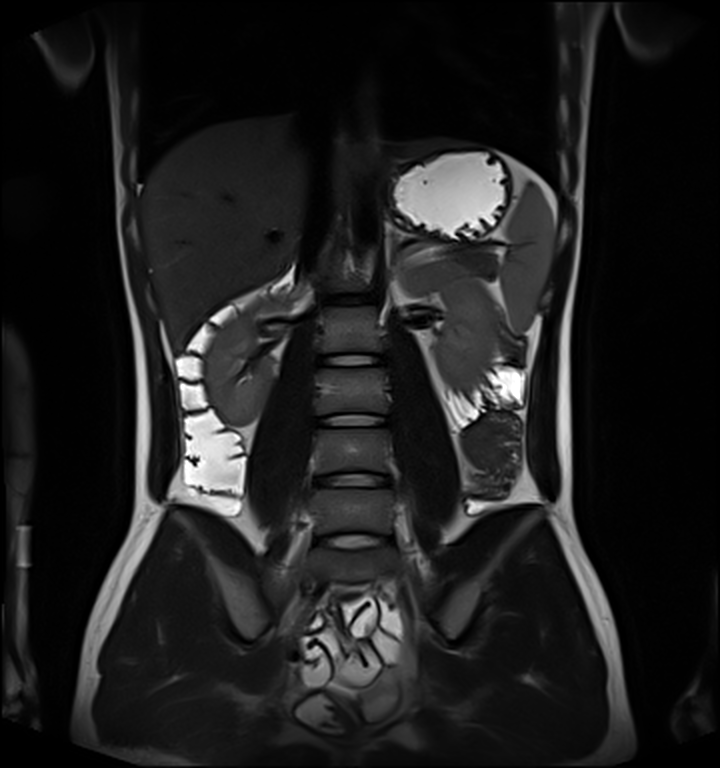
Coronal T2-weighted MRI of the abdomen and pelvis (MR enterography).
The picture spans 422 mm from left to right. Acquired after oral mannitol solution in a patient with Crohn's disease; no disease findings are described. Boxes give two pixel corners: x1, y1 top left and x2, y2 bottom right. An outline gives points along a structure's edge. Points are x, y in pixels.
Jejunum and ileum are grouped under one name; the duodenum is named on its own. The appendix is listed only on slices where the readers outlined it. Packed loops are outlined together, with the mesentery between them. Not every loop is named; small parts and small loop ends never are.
The slice passes through the stomach to the left of the midline, the duodenum to the right of the midline, the small bowel, the ascending colon to the right of the midline, the descending colon to the left of the midline, the sigmoid colon and the rectum.
The stomach is seen at box x1=388 y1=148 x2=513 y2=241.
Duodenum: box x1=264 y1=262 x2=299 y2=297.
Small bowel, 2 separate parts: box x1=298 y1=592 x2=405 y2=697; box x1=444 y1=362 x2=525 y2=487.
The ascending colon lies at outline 228,304 237,309 217,328 203,356 203,373 211,405 230,428 243,436 247,452 245,497 237,517 222,517 201,497 192,495 182,481 182,422 172,367 172,360 184,351 198,326.
The descending colon lies in 2 separate regions: outline 508,476 515,476 515,481 507,499 498,501 466,493 476,486 497,486; outline 496,318 514,336 527,338 525,369 515,361 506,363 502,355 502,336 494,327.
The sigmoid colon lies in 2 separate regions: outline 348,592 363,592 361,595 352,595 347,599 340,599 337,604 341,608 343,623 353,636 353,641 348,639 337,627 334,629 336,622 331,615 326,613 328,604 334,598; box x1=462 y1=494 x2=497 y2=517.
The rectum is seen at box x1=292 y1=684 x2=401 y2=739.